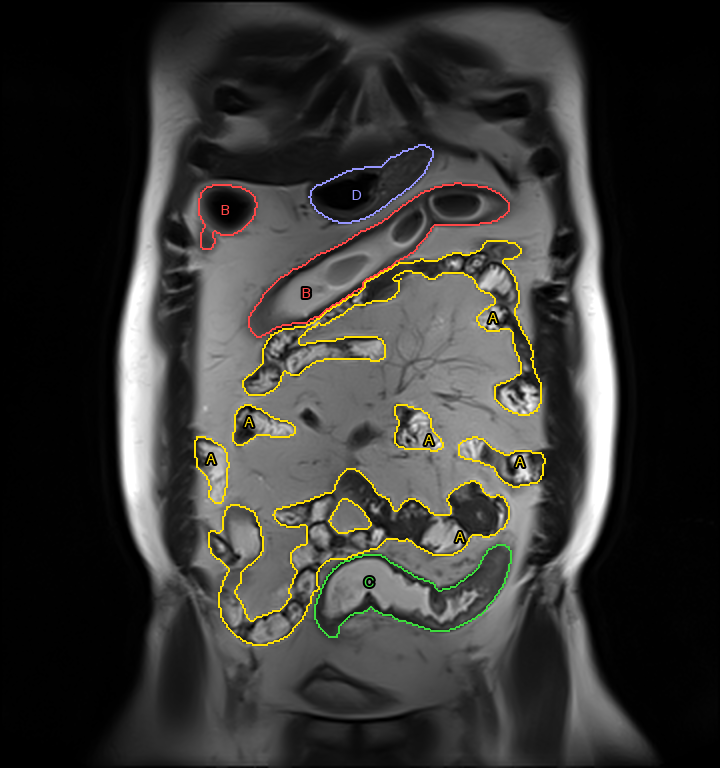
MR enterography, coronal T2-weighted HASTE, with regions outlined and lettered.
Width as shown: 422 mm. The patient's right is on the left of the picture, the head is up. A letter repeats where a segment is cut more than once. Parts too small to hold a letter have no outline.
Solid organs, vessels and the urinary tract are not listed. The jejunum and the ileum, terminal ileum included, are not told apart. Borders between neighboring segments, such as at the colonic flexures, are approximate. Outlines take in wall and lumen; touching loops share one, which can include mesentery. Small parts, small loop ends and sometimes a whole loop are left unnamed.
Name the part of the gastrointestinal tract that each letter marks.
A: small intestine
B: transverse colon
C: sigmoid colon
D: stomach